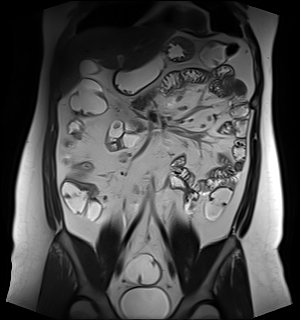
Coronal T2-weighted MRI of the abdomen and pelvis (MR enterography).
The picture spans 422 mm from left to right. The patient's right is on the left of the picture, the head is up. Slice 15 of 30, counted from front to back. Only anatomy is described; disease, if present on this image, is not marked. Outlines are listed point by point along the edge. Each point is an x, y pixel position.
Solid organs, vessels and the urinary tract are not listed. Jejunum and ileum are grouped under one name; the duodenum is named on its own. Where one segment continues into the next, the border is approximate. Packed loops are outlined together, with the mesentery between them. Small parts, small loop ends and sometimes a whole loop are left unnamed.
This slice shows the stomach on both sides of the midline, the small bowel on both sides of the midline, the cecum on the patient's right, the ascending colon on the patient's right, the transverse colon on both sides of the midline, the descending colon on the patient's left and the sigmoid colon.
The stomach lies at outline 174,36 183,36 193,42 195,50 191,58 181,62 166,60 165,67 161,74 152,83 134,95 124,95 114,88 112,84 112,76 115,71 122,68 135,68 146,63 158,54 160,54 164,45.
The small bowel lies in 4 separate regions: outline 73,119 79,119 84,124 82,136 78,140 67,133 67,124; outline 81,182 92,183 97,187 98,194 95,197 96,198 90,197 85,189 81,189 79,186; outline 114,120 121,120 136,133 137,140 133,146 122,148 116,151 108,150 105,145 105,137 110,124; outline 224,63 233,68 234,77 241,80 246,86 245,99 250,109 246,134 246,157 236,182 233,181 224,185 219,185 208,194 200,195 192,213 187,214 183,209 184,192 180,189 172,189 165,183 171,171 170,164 176,157 184,154 186,157 184,166 194,175 196,180 200,180 208,177 210,170 220,166 218,162 219,153 225,155 230,159 233,158 231,149 235,136 233,134 221,134 217,131 218,128 225,121 232,118 229,113 229,101 225,97 218,97 211,92 208,88 207,82 188,82 180,88 173,89 166,95 163,95 159,88 162,78 170,71 181,70 189,67 210,70.
The cecum lies at outline 82,190 86,192 90,199 96,199 101,204 100,216 95,221 90,221 84,216 74,214 64,203 63,198 77,194.
The ascending colon is seen at outline 84,161 90,162 93,165 93,168 92,170 86,172 78,177 74,178 77,181 78,186 81,190 77,193 62,197 60,193 60,185 62,181 67,176 74,173 74,164.
Transverse colon, 2 separate parts: outline 86,77 96,80 101,85 103,95 107,101 107,109 98,115 83,117 73,112 69,106 68,98 76,90 82,79; outline 210,40 219,40 228,43 237,42 239,44 239,49 226,61 213,67 209,67 199,58 199,52 203,45.
The descending colon occupies outline 229,183 233,183 235,185 230,201 224,207 219,216 213,220 208,219 204,213 204,204 208,200 209,194 215,188 224,186.
The sigmoid colon occupies outline 140,253 151,254 161,267 161,278 153,285 144,286 137,283 131,283 124,276 124,269 127,263.